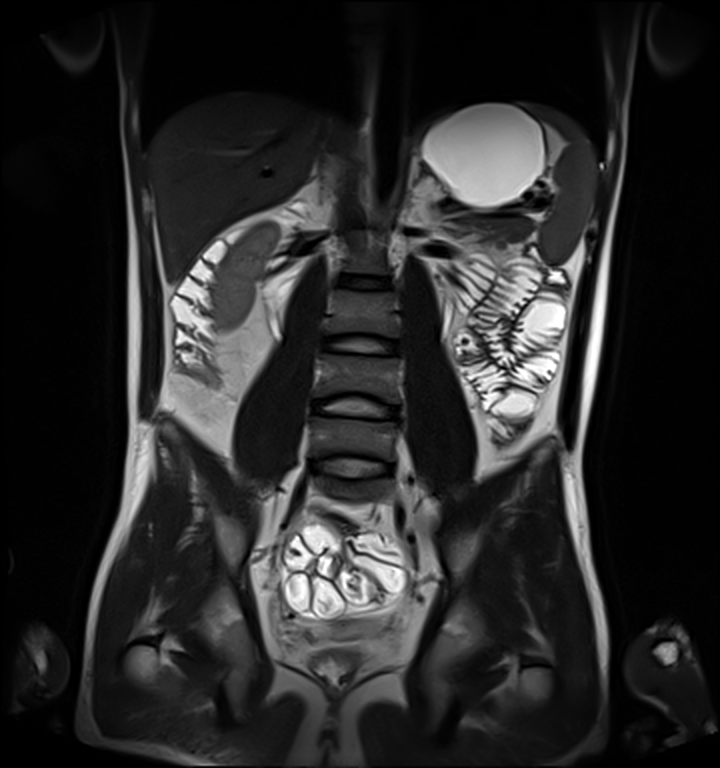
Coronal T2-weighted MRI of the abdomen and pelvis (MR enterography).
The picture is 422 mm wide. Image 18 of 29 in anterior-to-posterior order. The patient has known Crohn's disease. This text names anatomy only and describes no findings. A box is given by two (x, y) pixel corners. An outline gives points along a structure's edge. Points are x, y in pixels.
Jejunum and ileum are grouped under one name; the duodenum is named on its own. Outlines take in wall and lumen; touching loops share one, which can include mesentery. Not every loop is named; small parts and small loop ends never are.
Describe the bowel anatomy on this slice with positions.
The slice passes through the stomach on the patient's left, the duodenum on the patient's right, the small bowel on both sides of the midline, the cecum on the patient's right, the ascending colon on the patient's right, the descending colon on the patient's left, the sigmoid colon and the rectum.
The stomach occupies box (418, 100)-(549, 213).
The duodenum occupies outline (296, 198) (307, 202) (309, 217) (293, 234) (293, 243) (279, 266) (283, 270) (297, 264) (299, 273) (293, 291) (283, 304) (285, 329) (276, 335) (268, 325) (262, 284) (276, 273) (266, 265) (282, 227) (274, 219) (274, 214).
Small bowel, 2 separate parts: box (280, 522)-(407, 619); box (440, 252)-(565, 417).
The cecum lies at box (170, 346)-(223, 391).
The ascending colon lies at outline (228, 230) (241, 233) (219, 264) (213, 286) (213, 359) (187, 345) (176, 345) (172, 349) (168, 298) (200, 252).
Descending colon, 2 separate parts: box (486, 414)-(535, 449); outline (530, 244) (541, 248) (541, 257) (546, 264) (563, 268) (567, 272) (571, 291) (552, 289) (544, 285) (544, 270) (534, 265) (524, 253) (526, 246).
Sigmoid colon: outline (314, 502) (325, 502) (332, 510) (341, 512) (346, 518) (357, 522) (357, 533) (346, 535) (343, 529) (327, 519) (312, 517) (308, 508).
Rectum: box (308, 648)-(361, 689).